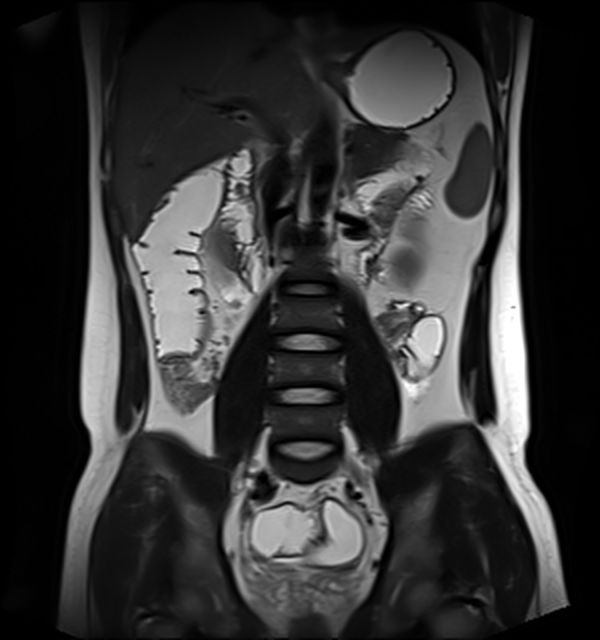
Bowel MRI (enterography), T2-weighted, coronal plane.
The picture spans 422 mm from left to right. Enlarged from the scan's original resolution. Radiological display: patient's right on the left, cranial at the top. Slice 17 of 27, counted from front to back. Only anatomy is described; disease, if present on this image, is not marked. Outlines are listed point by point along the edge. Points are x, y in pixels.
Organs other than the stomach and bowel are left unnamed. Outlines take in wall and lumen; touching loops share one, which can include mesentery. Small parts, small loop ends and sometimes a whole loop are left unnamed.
The stomach lies at outline 412,26 427,30 436,40 443,42 455,58 455,95 441,113 409,133 380,131 350,113 344,105 344,66 376,36 388,30 407,30.
The duodenum is seen at outline 244,146 255,152 257,162 253,191 257,202 259,235 265,238 269,260 267,265 279,264 283,272 259,297 252,293 240,275 236,246 232,238 227,231 218,227 222,205 220,196 224,193 224,176 228,162 232,154.
Jejunum/ileum, 4 separate parts: outline 224,322 229,322 231,324 231,333 223,342 219,351 215,354 215,357 209,363 204,363 202,361 202,354 206,351 210,342 214,339 218,328; outline 388,186 395,188 395,195 383,204 383,215 379,218 387,222 387,235 383,247 367,260 369,281 362,283 358,271 360,252 374,241 376,235 370,225 370,214 376,205 378,194; outline 392,300 423,302 428,314 445,320 443,353 435,371 423,381 402,381 394,367 392,354 374,323 374,318; outline 420,188 429,190 435,196 435,207 431,211 416,215 408,209 408,198.
The appendix occupies outline 214,358 217,362 215,389 213,390 213,395 208,395 208,390 212,385 212,382 210,381 210,368 212,367 212,360.
The cecum occupies outline 170,354 189,360 189,367 195,377 211,382 207,397 191,413 185,415 178,413 168,403 154,367 154,360 165,360.
The ascending colon occupies outline 182,174 205,184 221,198 219,215 215,223 199,232 201,243 197,248 203,283 211,298 211,333 201,344 199,355 193,359 184,359 175,353 158,359 148,300 138,279 136,264 130,257 130,246 144,225 150,208 160,203 160,194.
The transverse colon lies at outline 228,154 229,161 223,176 223,193 216,193 207,183 188,175 188,170 194,164.
Descending colon: outline 418,148 429,152 429,173 417,174 421,185 413,191 402,191 401,187 388,185 377,194 373,209 369,213 362,213 354,193 354,182 358,176 391,166 398,158 409,156.
The sigmoid colon lies at outline 326,494 335,494 344,506 355,512 355,517 324,523 327,539 310,543 299,553 262,559 250,551 248,532 256,508 273,504 276,500 291,500 298,508 313,508.
Rectum: outline 354,518 359,518 365,526 367,551 353,569 302,567 299,563 292,563 288,557 290,554 299,554 302,548 310,544 325,542 328,534 324,531 324,524 337,524.